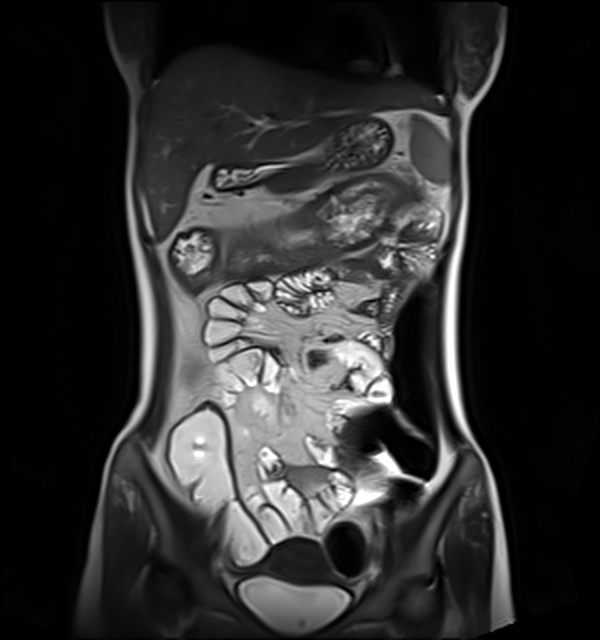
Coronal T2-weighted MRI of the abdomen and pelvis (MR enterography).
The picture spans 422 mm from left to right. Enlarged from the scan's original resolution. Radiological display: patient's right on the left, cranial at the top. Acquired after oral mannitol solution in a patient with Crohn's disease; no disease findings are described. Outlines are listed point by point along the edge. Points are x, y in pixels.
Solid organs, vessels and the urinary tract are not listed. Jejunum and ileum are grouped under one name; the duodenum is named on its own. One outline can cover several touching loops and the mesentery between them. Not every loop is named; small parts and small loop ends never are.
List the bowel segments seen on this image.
This slice shows the stomach on both sides of the midline, the small bowel on both sides of the midline, the transverse colon on both sides of the midline, the descending colon to the left of the midline and the sigmoid colon.
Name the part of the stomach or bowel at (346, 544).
Sigmoid colon.
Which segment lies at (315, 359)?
Small bowel.
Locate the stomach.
Outline 284,160 301,161 280,169 243,193 220,193 208,183 210,172 218,164; outline 364,112 377,114 391,126 395,145 389,157 367,169 322,171 314,158 324,153 344,118.
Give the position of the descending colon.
Outline 422,284 433,286 441,296 439,313 427,338 429,357 425,360 431,376 429,393 433,400 433,423 441,444 437,447 426,445 410,427 394,399 390,375 396,316 412,292.
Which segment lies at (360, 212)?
Transverse colon.